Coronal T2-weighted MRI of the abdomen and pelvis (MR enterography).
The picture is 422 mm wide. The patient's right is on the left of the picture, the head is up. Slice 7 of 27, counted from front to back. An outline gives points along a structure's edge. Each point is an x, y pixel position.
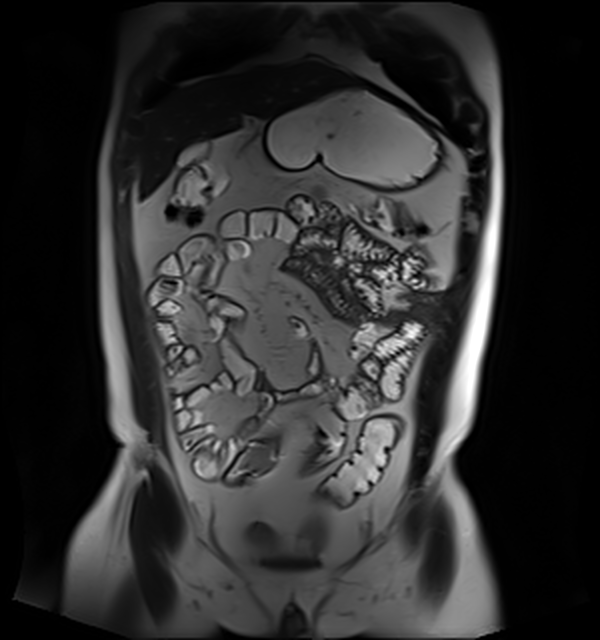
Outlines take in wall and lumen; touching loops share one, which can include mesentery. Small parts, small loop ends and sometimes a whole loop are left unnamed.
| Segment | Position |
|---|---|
| stomach | outline 344,88 369,88 415,110 443,144 445,155 439,171 413,189 388,193 336,177 319,163 295,173 276,167 262,147 262,134 268,120 284,110 317,102 |
| small intestine | outline 314,186 321,186 327,192 328,202 335,204 344,216 353,218 374,238 391,244 400,252 414,244 429,252 431,263 425,273 437,278 441,286 441,305 435,323 417,348 413,367 405,380 405,393 399,401 384,403 355,421 346,421 336,411 332,405 334,400 327,393 278,403 263,418 261,427 251,436 253,439 231,460 231,465 221,476 221,483 202,481 190,471 190,458 178,445 168,388 183,392 198,384 207,384 221,372 224,366 220,363 220,342 206,341 214,335 208,314 189,293 182,293 177,299 183,309 173,318 173,323 182,342 186,333 182,324 193,324 195,347 201,352 201,361 168,379 164,375 162,346 152,329 154,312 144,297 146,288 156,277 156,264 186,238 194,234 211,234 217,238 218,222 224,214 254,208 281,210 290,196 309,196, not counting the area inside outline 264,238 273,238 289,246 287,257 279,264 280,272 299,278 317,292 332,316 355,326 349,338 347,355 357,364 357,371 347,383 342,385 335,375 326,371 320,344 310,337 308,324 297,315 290,315 287,323 298,340 309,340 305,362 309,379 291,389 274,387 264,370 244,355 234,334 228,331 230,324 239,324 248,317 248,310 235,299 214,290 220,283 224,268 230,262 247,260 254,251 252,242 and outline 220,392 231,392 238,398 257,394 259,400 257,411 242,419 235,433 227,437 218,435 216,426 206,421 202,410 198,409 204,400 |
| transverse colon | outline 200,160 209,162 218,174 227,176 225,189 203,208 205,215 199,225 188,227 181,219 168,221 164,208 176,174 186,164; outline 374,196 387,196 403,202 416,220 423,220 431,228 431,233 410,241 364,223 352,209 352,204 371,202 |
| sigmoid colon | outline 284,422 289,424 287,441 275,465 245,487 226,489 222,476 232,465 232,460 258,434; outline 314,400 329,402 345,420 347,441 345,451 333,463 313,475 300,475 300,452 314,439 314,434 310,424 296,421 294,414; outline 386,412 399,414 405,420 405,431 391,452 391,461 381,481 345,509 318,499 314,495 318,484 350,457 364,420 |